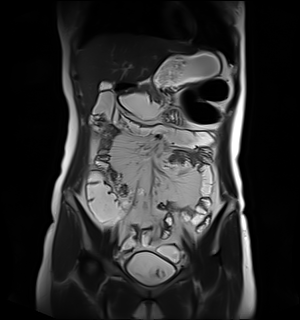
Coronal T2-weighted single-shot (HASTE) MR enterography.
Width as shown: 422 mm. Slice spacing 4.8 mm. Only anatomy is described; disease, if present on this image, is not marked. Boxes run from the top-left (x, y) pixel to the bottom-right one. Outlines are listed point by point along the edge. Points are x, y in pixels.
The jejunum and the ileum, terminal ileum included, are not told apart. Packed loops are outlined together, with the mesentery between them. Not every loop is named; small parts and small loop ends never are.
This slice shows the stomach on both sides of the midline, the small bowel on both sides of the midline, the cecum on the patient's right, the ascending colon on the patient's right, the transverse colon on both sides of the midline, the descending colon on the patient's left and the sigmoid colon.
Stomach: outline 198,50 210,50 220,57 222,63 222,70 220,74 203,83 185,86 174,93 170,106 157,118 152,120 142,120 125,110 118,103 117,93 114,89 116,83 122,81 135,84 139,90 145,90 153,96 156,93 151,83 151,76 157,66 167,56 173,53 190,54.
The small bowel lies in 3 separate regions: outline 109,125 112,125 120,130 120,132 113,138 108,153 110,155 109,163 111,167 122,175 120,182 126,184 130,191 125,197 120,196 116,192 114,189 114,183 111,179 93,164 93,160 97,154 101,135; outline 209,147 211,147 213,153 213,161 211,163 213,184 212,191 209,195 211,204 208,209 208,213 203,218 202,221 194,225 188,221 185,221 179,213 175,211 172,213 173,224 171,227 171,233 167,238 160,239 154,248 144,247 138,241 130,254 127,257 124,257 119,250 122,241 129,233 128,228 131,224 136,224 139,229 152,226 157,229 158,232 163,226 163,219 167,212 166,210 157,208 157,205 160,202 171,201 176,208 180,209 188,206 193,209 201,196 200,187 202,178 200,173 194,167 170,163 168,161 168,157 172,153 172,151 174,149 192,150; box (163, 109) to (184, 126).
The cecum occupies outline 114,197 116,197 119,203 119,219 112,226 104,225 97,221 90,212 87,206 87,201 91,201 98,206 104,206.
Ascending colon, 2 separate parts: outline 92,168 100,170 106,176 107,181 116,196 112,197 104,205 98,205 93,201 86,199 86,176; outline 104,90 112,91 115,106 108,124 105,126 98,136 95,137 91,128 92,123 90,121 91,109 95,103 98,94.
The transverse colon appears in 2 parts: outline 115,107 127,117 142,125 154,125 160,123 179,129 212,129 216,133 215,142 208,147 197,147 192,149 180,148 168,145 160,135 144,137 130,133 124,129 120,129 112,124 109,124; box (179, 79) to (229, 124).
Descending colon: outline 210,212 212,212 210,223 200,233 195,234 195,227 202,222 204,218.
The sigmoid colon lies at box (156, 243) to (180, 263).